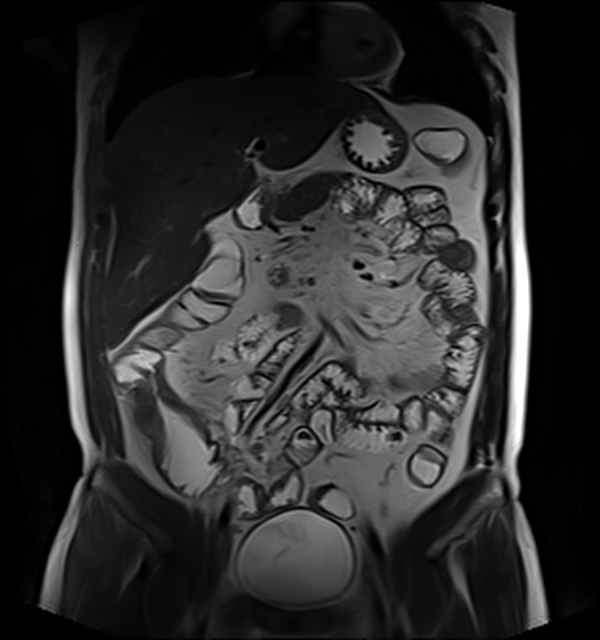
Magnetic resonance enterography at 3 T, coronal T2 HASTE.
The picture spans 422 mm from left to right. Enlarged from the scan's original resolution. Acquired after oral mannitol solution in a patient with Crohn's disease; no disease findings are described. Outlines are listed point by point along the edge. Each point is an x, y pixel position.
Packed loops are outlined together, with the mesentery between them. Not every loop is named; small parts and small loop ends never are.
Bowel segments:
- Stomach: outline 370,110 387,112 407,134 407,155 393,171 362,171 348,161 342,149 340,130 346,120
- Duodenum: outline 256,186 265,190 265,223 261,229 255,231 240,229 234,223 232,212 236,204
- Small intestine: outline 280,302 297,304 303,310 305,317 299,330 299,341 269,393 264,393 255,402 243,420 243,429 231,440 231,447 221,448 231,470 231,479 227,483 212,485 201,497 184,497 176,493 154,467 152,440 134,425 134,400 143,398 150,416 158,413 156,394 138,393 136,384 147,380 150,374 163,372 169,385 188,406 208,418 217,418 228,397 230,382 251,372 254,366 245,361 235,365 214,363 210,359 214,344 233,340 238,328 254,314 263,314 267,325 273,326 276,323 274,308; outline 346,174 365,176 398,190 418,184 443,188 451,212 451,225 460,238 473,244 477,256 471,272 477,290 473,309 485,326 485,337 475,379 461,415 453,421 440,423 431,431 412,433 403,443 377,453 330,443 311,463 301,468 303,493 299,503 261,519 238,519 234,488 240,478 251,478 266,488 282,483 282,472 272,469 270,462 278,457 296,424 293,421 288,423 275,435 268,433 268,426 282,413 290,394 314,370 328,360 351,360 355,373 369,382 367,395 361,400 364,406 376,400 401,402 412,392 394,391 388,378 409,376 437,364 448,345 443,337 436,335 420,311 420,302 428,292 416,283 416,276 432,256 392,253 388,247 388,232 381,225 371,219 346,221 334,211 330,207 332,188; outline 276,264 283,264 289,270 289,281 281,287 268,283 268,272
- Appendix: outline 132,384 137,386 138,394 145,394 146,396 155,398 155,411 153,413 150,413 150,404 147,399 144,399 143,397 134,397
- Cecum: outline 118,360 149,374 149,377 139,383 132,383 129,389 118,387 112,377 112,364
- Ascending colon: outline 224,238 241,242 247,282 233,302 229,315 205,329 188,331 181,341 165,352 163,371 146,373 123,359 114,361 118,350 202,269 202,262 210,257 208,252 216,243 214,240
- Transverse colon: outline 422,128 459,128 469,138 469,149 455,163 443,167 436,165 412,143 414,134
- Descending colon: outline 440,424 453,424 454,428 459,428 451,455 440,453 431,443 422,443 426,441 424,438 432,428 439,428
- Sigmoid colon: outline 322,484 335,484 349,494 355,504 355,515 351,519 342,521 308,503 308,494; outline 418,444 431,444 440,454 449,456 443,477 431,489 412,485 406,475 406,460